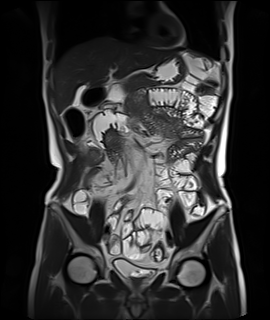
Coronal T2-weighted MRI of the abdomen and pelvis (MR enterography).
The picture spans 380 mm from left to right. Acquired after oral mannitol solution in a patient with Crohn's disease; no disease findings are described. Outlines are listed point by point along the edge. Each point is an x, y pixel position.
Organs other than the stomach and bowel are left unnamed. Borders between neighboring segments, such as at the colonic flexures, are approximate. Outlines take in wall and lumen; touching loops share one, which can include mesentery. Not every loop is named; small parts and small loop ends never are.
This slice shows the stomach on both sides, the small intestine (jejunum and ileum) on both sides, the ascending colon on the right side, the transverse colon on both sides, the descending colon on the left side and the sigmoid colon.
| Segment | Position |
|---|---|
| stomach | outline 115,83 118,84 120,90 124,95 123,101 120,103 105,101 96,106 88,107 81,102 81,95 84,90 98,86 104,87 106,90 108,90; outline 174,56 179,56 184,65 184,72 181,79 174,84 163,84 157,81 152,76 154,68 159,63 |
| small intestine (jejunum and ileum) | outline 99,166 102,167 102,171 94,172 89,177 92,200 89,203 88,211 85,215 77,214 72,208 72,195 76,190 82,187 82,180 85,174 92,167; outline 110,130 116,131 123,139 120,160 116,163 112,163 106,155 104,137; outline 154,87 176,88 192,93 197,100 197,110 207,122 207,125 204,129 204,144 200,149 199,155 194,165 193,174 196,177 199,185 194,202 188,207 184,206 177,194 177,189 173,186 171,189 174,193 172,200 164,212 167,218 167,224 162,229 154,230 151,233 151,241 143,243 138,248 141,253 144,253 141,258 135,260 129,259 122,254 112,255 108,252 107,241 111,231 106,223 106,219 113,211 113,206 116,201 124,196 128,200 120,211 120,217 115,229 112,232 115,234 120,232 124,223 123,218 128,210 133,210 132,218 134,219 142,207 157,208 155,191 158,187 158,181 154,174 155,163 153,156 157,153 164,154 167,148 173,142 173,140 160,134 147,135 133,131 130,128 129,120 130,118 134,119 137,116 126,111 125,109 125,103 130,93 139,88 147,89 |
| ascending colon | outline 70,107 76,107 83,115 84,134 79,139 79,141 85,147 85,151 90,154 92,159 95,162 94,165 84,164 84,160 82,158 80,150 72,139 72,136 63,121 62,113 |
| transverse colon | outline 105,109 111,109 113,111 118,111 125,114 128,118 127,125 129,127 129,131 126,133 120,133 114,129 109,129 103,137 103,152 105,158 100,162 96,162 91,154 88,152 89,146 87,142 93,139 91,128 92,118; outline 184,52 189,52 196,56 207,57 213,62 213,66 208,74 208,78 201,79 195,85 195,93 180,87 184,76 187,73 187,69 182,59 182,54 |
| descending colon | outline 201,187 203,189 204,198 207,203 207,210 202,215 191,215 189,213 191,212 191,209 197,202 196,196 198,189; outline 204,79 213,79 218,82 218,86 215,88 215,93 219,97 218,106 215,114 208,121 205,120 205,118 198,110 198,100 197,94 195,92 196,85 |
| sigmoid colon | outline 158,241 160,241 163,244 167,254 163,260 155,262 151,258 149,251 147,253 141,252 139,248 143,244 148,242 151,242 154,246 |